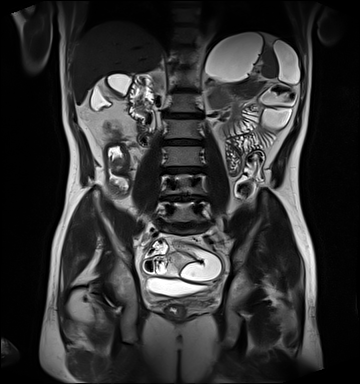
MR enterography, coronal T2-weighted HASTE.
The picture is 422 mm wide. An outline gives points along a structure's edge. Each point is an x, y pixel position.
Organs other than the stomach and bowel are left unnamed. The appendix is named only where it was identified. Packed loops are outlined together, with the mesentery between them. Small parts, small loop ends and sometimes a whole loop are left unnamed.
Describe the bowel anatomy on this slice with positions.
The stomach lies at outline 243,31 255,31 264,40 262,53 249,76 242,81 233,83 222,83 208,77 203,70 203,64 209,50 222,38.
The duodenum occupies outline 136,74 149,74 152,77 154,88 154,99 151,109 152,122 148,126 151,136 150,142 146,146 141,146 138,143 136,122 127,114 128,93 133,81 133,76.
The small intestine appears in 2 parts: outline 159,238 164,239 168,244 168,250 166,253 168,261 166,265 173,271 176,271 179,277 149,275 142,270 141,262 145,252 151,246 152,243; outline 245,102 255,103 260,106 258,128 273,133 275,140 263,150 253,151 245,157 244,156 239,173 231,176 225,157 225,143 219,137 219,129 229,123 236,110.
The cecum is seen at outline 109,164 117,164 127,170 131,183 126,196 117,196 107,186 105,182 105,166.
The ascending colon appears in 2 parts: outline 112,73 126,73 132,76 132,81 126,97 123,99 114,98 112,104 97,83 104,77; outline 112,130 119,131 121,140 127,147 129,154 128,169 117,163 109,163 105,165 103,149 112,137.
The transverse colon lies at outline 96,84 100,87 112,105 100,111 93,111 89,106 90,94.
Descending colon, 2 separate parts: outline 253,152 263,152 265,155 262,167 264,180 258,184 251,195 244,200 237,200 233,196 233,185 242,173 246,157; outline 277,40 282,41 296,51 299,58 301,76 300,81 292,87 296,100 288,123 278,132 273,132 265,130 260,126 260,116 263,107 257,101 257,97 268,87 281,83 278,80 279,64 273,50 273,44.
Sigmoid colon: outline 174,240 198,245 219,256 223,264 221,273 215,279 199,283 182,279 177,269 167,265 169,261 167,258 168,254 175,250 172,245.
The rectum occupies outline 170,304 183,305 186,310 184,317 181,319 171,318 164,311 164,308.